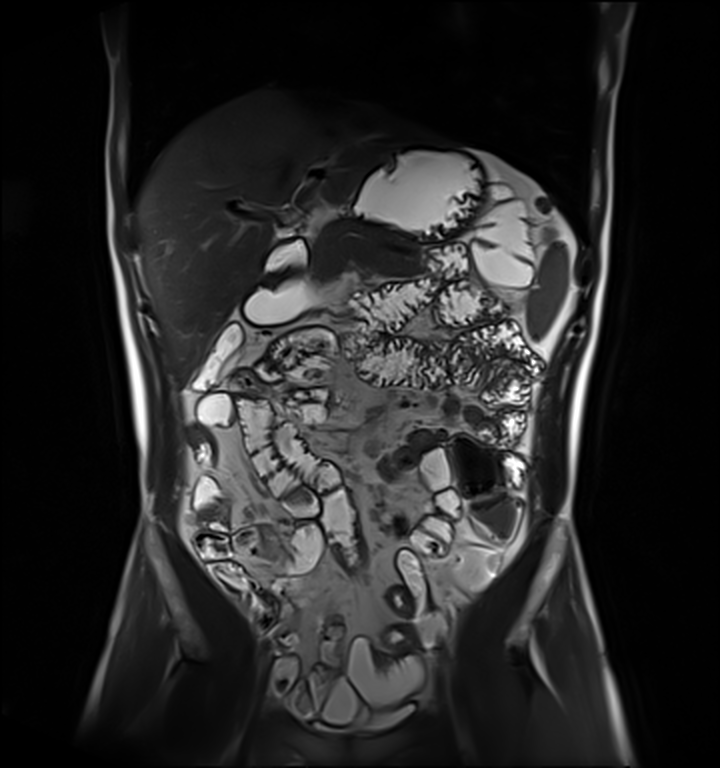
Bowel MRI (enterography), T2-weighted, coronal plane.
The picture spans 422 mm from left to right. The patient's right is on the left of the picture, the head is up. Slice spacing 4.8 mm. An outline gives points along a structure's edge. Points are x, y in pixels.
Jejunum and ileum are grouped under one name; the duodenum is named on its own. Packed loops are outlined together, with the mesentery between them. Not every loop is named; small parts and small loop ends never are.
Seen on this image: the stomach on both sides of the midline, the duodenum on the patient's right, the small bowel on both sides of the midline, the transverse colon on the patient's right, the descending colon on the patient's left and the sigmoid colon on the patient's left.
{"stomach": "outline (284, 268) (307, 268) (311, 277) (324, 286) (343, 282) (347, 284) (347, 293) (333, 305) (312, 311) (289, 325) (273, 329) (248, 325) (240, 315) (242, 298) (262, 274); outline (410, 146) (461, 148) (475, 154) (485, 166) (489, 182) (487, 205) (467, 233) (443, 243) (418, 243) (391, 227) (366, 223) (352, 215) (350, 204) (364, 176) (394, 152)", "duodenum": "outline (288, 236) (303, 236) (307, 240) (311, 250) (309, 265) (262, 273) (260, 266) (264, 254) (272, 244)", "small bowel": "outline (444, 242) (463, 242) (467, 246) (473, 275) (511, 306) (511, 317) (521, 326) (527, 343) (545, 360) (527, 429) (517, 448) (527, 460) (525, 481) (521, 489) (508, 489) (500, 461) (502, 454) (476, 439) (459, 419) (450, 421) (444, 417) (445, 391) (422, 391) (401, 385) (372, 387) (358, 379) (347, 359) (335, 358) (321, 380) (333, 392) (329, 415) (317, 427) (302, 427) (301, 433) (314, 454) (333, 460) (341, 468) (359, 510) (367, 563) (359, 573) (348, 575) (328, 549) (313, 571) (287, 580) (287, 597) (295, 604) (291, 625) (299, 634) (295, 651) (301, 667) (307, 670) (320, 655) (322, 624) (332, 616) (339, 616) (345, 624) (344, 646) (354, 636) (367, 636) (379, 648) (380, 634) (386, 626) (409, 622) (423, 650) (427, 679) (421, 691) (393, 709) (376, 713) (367, 725) (336, 729) (306, 723) (294, 717) (270, 687) (272, 648) (264, 632) (248, 617) (238, 598) (206, 571) (192, 547) (198, 526) (190, 509) (190, 490) (202, 468) (194, 461) (186, 430) (194, 421) (196, 400) (206, 392) (221, 390) (234, 370) (251, 366) (270, 340) (306, 324) (321, 324) (341, 332) (350, 323) (348, 302) (356, 290) (415, 278) (424, 267) (424, 250) (430, 244), not counting the area inside outline (418, 316) (427, 316) (431, 324) (433, 331) (427, 337) (416, 337) (404, 331), outline (454, 388) (461, 388) (473, 394) (475, 401) (473, 403) (462, 403) (460, 398) (452, 391) and outline (232, 426) (239, 428) (241, 445) (259, 491) (281, 506) (291, 524) (287, 534) (285, 573) (267, 587) (256, 583) (236, 556) (249, 554) (271, 558) (280, 538) (267, 525) (234, 529) (232, 504) (212, 473) (218, 465) (218, 440) (214, 430) (227, 430); outline (418, 428) (445, 428) (453, 434) (447, 442) (447, 459) (453, 487) (463, 500) (463, 517) (455, 526) (453, 547) (443, 559) (420, 557) (408, 547) (405, 535) (392, 537) (390, 514) (401, 512) (411, 528) (430, 505) (430, 492) (422, 485) (418, 472) (408, 469) (397, 479) (386, 481) (376, 471) (376, 464); outline (400, 582) (411, 590) (413, 596) (413, 615) (409, 619) (398, 615) (384, 599) (386, 590)", "transverse colon": "outline (232, 320) (237, 320) (245, 330) (239, 361) (219, 385) (201, 393) (192, 391) (190, 382) (202, 367) (220, 330)", "descending colon": "outline (432, 602) (449, 614) (449, 631) (437, 649) (424, 651) (412, 620) (416, 612); outline (458, 434) (469, 434) (501, 454) (503, 489) (525, 504) (519, 533) (503, 552) (497, 579) (475, 597) (466, 597) (454, 581) (456, 556) (474, 535) (468, 523) (468, 502) (460, 493) (450, 451) (450, 442); outline (510, 196) (527, 204) (535, 244) (535, 279) (519, 305) (504, 301) (476, 277) (468, 253) (468, 240) (484, 212) (494, 202)", "sigmoid colon": "outline (402, 546) (411, 548) (423, 562) (433, 598) (431, 603) (415, 613) (412, 590) (400, 581) (394, 569) (394, 554)"}